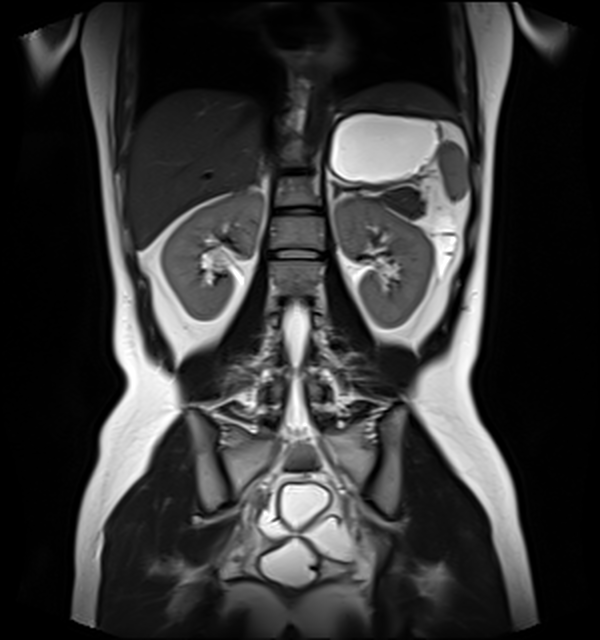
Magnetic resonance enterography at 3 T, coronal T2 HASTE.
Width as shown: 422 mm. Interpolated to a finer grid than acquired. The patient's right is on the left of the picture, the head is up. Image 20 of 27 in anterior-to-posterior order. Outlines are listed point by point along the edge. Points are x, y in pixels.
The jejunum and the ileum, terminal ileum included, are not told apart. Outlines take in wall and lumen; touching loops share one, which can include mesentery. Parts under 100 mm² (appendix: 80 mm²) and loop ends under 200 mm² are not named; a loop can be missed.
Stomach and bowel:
- Stomach: outline 356,110 415,114 437,120 441,141 433,159 407,181 362,185 338,179 326,163 328,136 340,116
- Small intestine (jejunum and ileum): outline 270,504 285,528 281,537 268,537 256,525 258,514
- Descending colon: outline 434,208 447,212 457,236 453,259 441,277 436,275 436,260 430,238 420,225 426,212
- Sigmoid colon: outline 334,514 345,522 355,542 355,553 345,563 328,559 302,537 304,528 315,526
- Rectum: outline 288,536 301,536 323,556 319,577 309,587 288,589 276,585 264,579 256,569 258,554; outline 284,482 317,482 325,486 333,494 333,507 324,511 317,521 294,533 282,525 282,518 276,511 276,492